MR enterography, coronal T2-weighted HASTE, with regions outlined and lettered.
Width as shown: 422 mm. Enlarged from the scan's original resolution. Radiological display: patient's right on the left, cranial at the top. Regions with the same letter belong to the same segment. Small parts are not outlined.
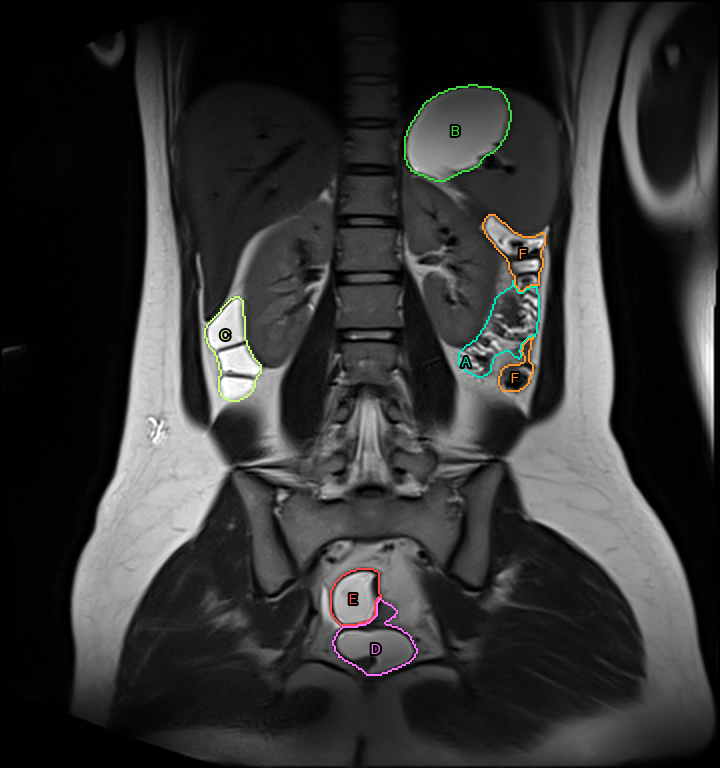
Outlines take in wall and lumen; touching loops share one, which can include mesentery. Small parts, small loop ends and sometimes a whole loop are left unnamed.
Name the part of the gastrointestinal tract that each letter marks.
A: small intestine (jejunum and ileum)
B: stomach
C: ascending colon
D: rectum
E: sigmoid colon
F: descending colon